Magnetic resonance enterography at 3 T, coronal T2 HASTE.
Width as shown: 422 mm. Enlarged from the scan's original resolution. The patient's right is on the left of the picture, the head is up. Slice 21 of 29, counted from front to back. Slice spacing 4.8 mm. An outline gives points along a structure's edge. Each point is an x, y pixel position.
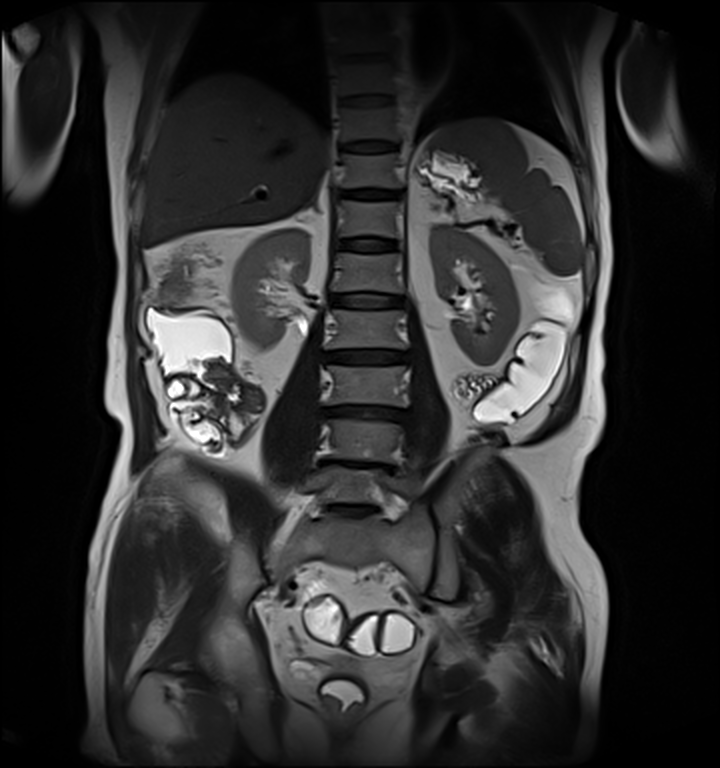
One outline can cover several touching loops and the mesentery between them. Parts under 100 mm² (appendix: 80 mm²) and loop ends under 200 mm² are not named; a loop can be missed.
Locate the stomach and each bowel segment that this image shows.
The stomach is seen at outline 434,150 463,154 479,166 479,201 454,205 454,196 449,193 442,191 432,195 424,180 416,175 416,160.
The small intestine lies in 3 separate regions: outline 174,378 187,378 201,388 202,394 207,392 211,396 213,407 207,410 208,418 217,422 230,412 245,416 241,437 232,443 232,432 228,431 225,436 231,450 225,459 208,457 202,446 182,429 180,418 168,413 168,406 174,398 166,393 166,386; outline 214,358 225,358 231,369 241,376 241,383 212,385 202,375 202,362; outline 460,376 493,376 495,381 466,403 452,399 452,384.
The appendix appears in 2 parts: outline 256,418 257,421 261,424 257,428 257,431 253,435 249,436 249,439 245,445 242,445 241,447 232,447 230,442 232,444 237,442 242,437 244,430 249,428 250,424; outline 254,384 259,384 265,392 265,409 263,413 259,411 257,413 255,411 248,413 252,403 252,396 256,393.
The cecum lies at outline 162,358 201,362 201,379 216,388 239,386 241,392 242,382 247,380 255,386 249,409 243,415 237,411 216,415 216,396 202,389 193,379 174,377 164,385 160,381 160,368 156,365.
The ascending colon lies at outline 182,258 191,260 189,279 195,282 195,289 183,305 213,308 225,318 231,332 233,361 223,355 201,361 158,357 152,349 142,316 148,304 158,303 160,282.
The descending colon is seen at outline 540,286 565,288 573,296 573,323 567,330 569,343 559,377 551,391 515,423 476,425 470,419 472,402 494,385 504,364 516,357 514,344 526,333 524,330 544,317 534,297.
Sigmoid colon: outline 316,594 337,598 350,620 368,610 401,610 419,626 419,637 407,653 397,657 356,655 310,639 302,612 304,604.
The rectum is seen at outline 332,672 353,672 363,678 369,690 367,703 354,705 349,713 344,713 333,699 318,699 316,684.